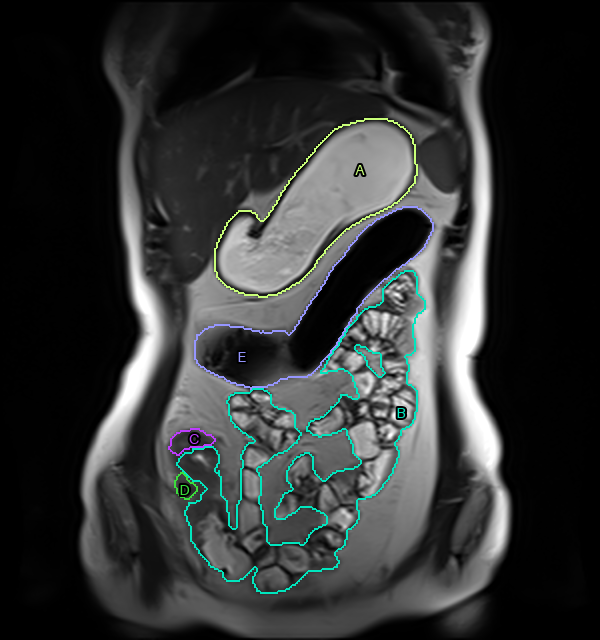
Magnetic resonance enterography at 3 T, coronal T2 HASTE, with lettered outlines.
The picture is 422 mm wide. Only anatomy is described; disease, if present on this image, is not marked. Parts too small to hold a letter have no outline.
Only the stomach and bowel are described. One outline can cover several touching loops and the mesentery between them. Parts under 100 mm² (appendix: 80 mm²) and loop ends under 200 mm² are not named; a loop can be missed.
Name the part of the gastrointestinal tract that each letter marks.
A: stomach
B: jejunum/ileum
C: ascending colon
D: cecum
E: transverse colon